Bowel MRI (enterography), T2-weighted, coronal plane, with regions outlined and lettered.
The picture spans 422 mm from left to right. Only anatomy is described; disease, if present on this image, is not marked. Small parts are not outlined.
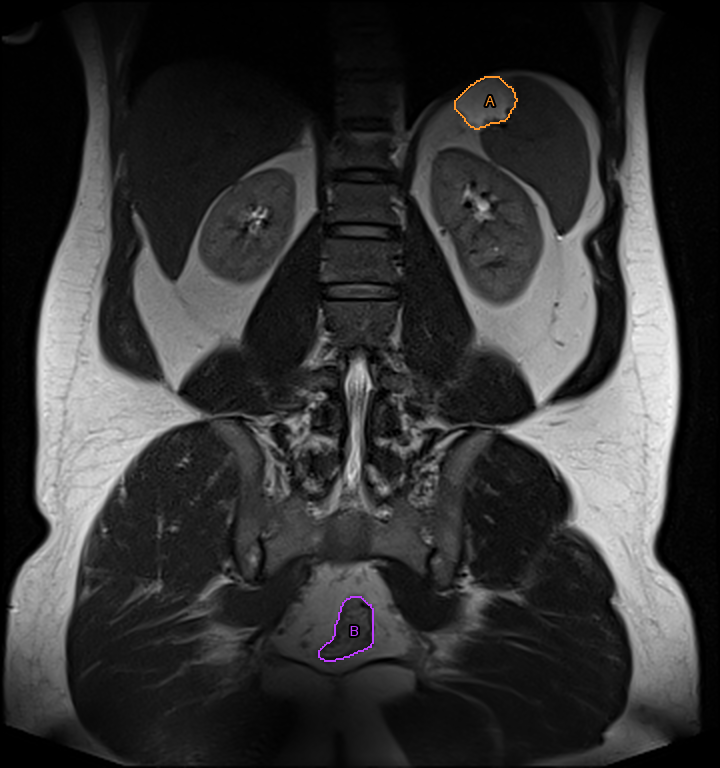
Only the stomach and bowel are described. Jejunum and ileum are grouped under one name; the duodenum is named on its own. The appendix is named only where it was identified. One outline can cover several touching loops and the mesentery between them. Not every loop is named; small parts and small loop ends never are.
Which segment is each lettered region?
A: stomach
B: rectum